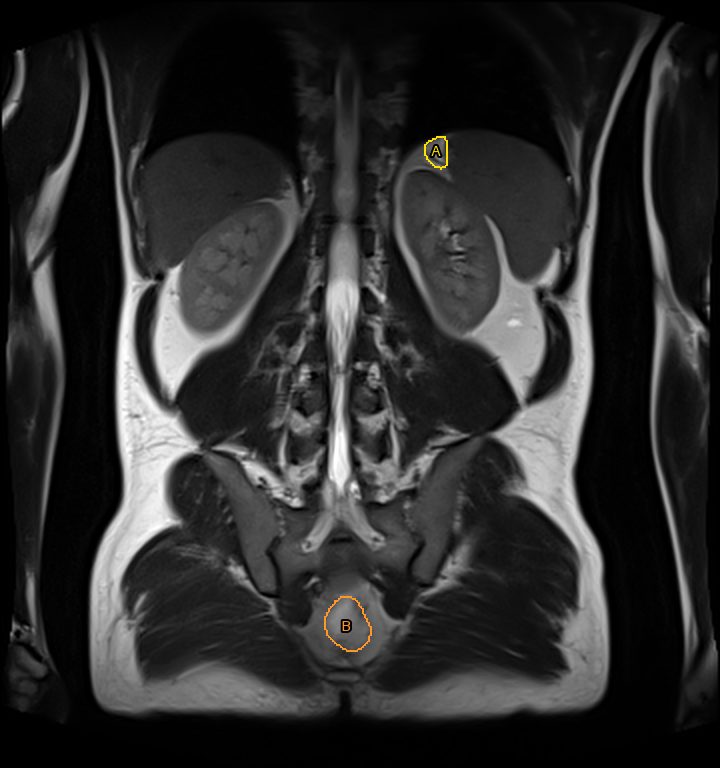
Bowel MRI (enterography), T2-weighted, coronal plane, with lettered outlines.
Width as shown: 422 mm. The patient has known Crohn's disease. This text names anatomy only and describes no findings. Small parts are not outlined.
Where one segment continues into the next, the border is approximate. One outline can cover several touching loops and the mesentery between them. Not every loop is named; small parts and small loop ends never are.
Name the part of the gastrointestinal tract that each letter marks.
A: stomach
B: rectum